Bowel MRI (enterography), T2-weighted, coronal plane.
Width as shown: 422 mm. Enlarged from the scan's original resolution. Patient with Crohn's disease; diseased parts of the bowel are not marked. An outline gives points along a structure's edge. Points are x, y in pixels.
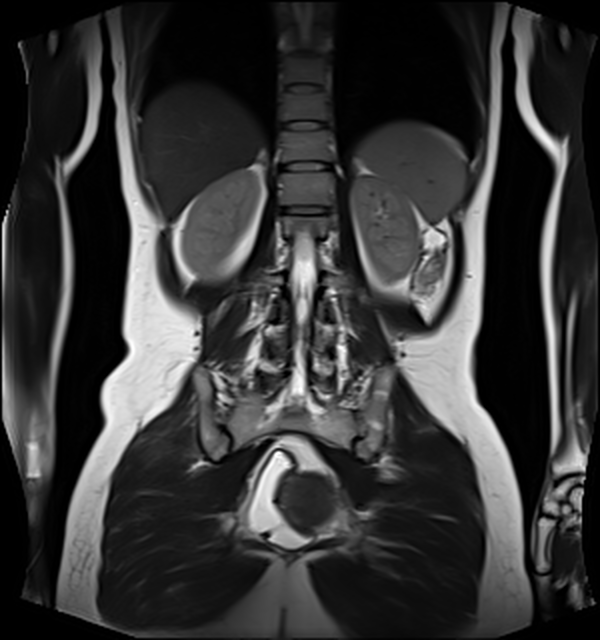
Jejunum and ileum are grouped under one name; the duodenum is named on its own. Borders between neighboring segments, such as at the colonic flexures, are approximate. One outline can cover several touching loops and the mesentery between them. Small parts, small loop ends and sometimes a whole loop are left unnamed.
Seen on this image: the descending colon on the left side and the rectum.
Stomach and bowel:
- Descending colon: outline 426,224 437,226 447,234 447,257 439,285 433,288 431,295 418,297 410,291 410,278 420,255 420,232
- Rectum: outline 274,448 289,450 297,460 295,471 283,478 277,494 277,503 291,525 313,538 295,549 284,549 266,541 254,533 246,521 246,510 258,472